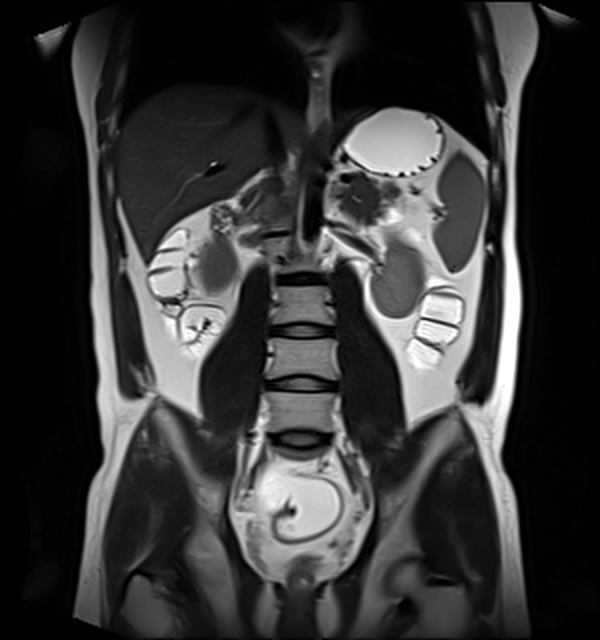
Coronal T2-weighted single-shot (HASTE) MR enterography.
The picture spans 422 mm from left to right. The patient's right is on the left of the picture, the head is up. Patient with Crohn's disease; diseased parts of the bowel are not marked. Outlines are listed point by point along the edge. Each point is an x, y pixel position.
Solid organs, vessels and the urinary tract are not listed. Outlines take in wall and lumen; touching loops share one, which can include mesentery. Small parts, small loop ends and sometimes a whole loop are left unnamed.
Seen on this image: the stomach on the left side, the duodenum on the right side, the small intestine on the right side, the cecum on the right side, the ascending colon on the right side, the descending colon on the left side, the sigmoid colon and the rectum.
The stomach lies at outline 382,106 417,108 431,114 441,124 445,147 433,167 411,177 384,177 358,167 342,155 342,134 356,120.
Duodenum: outline 218,202 235,204 233,221 229,231 223,235 216,235 210,229 210,208.
The small intestine lies at outline 184,304 213,304 221,306 227,314 215,337 203,346 199,355 192,355 185,341 178,343 178,316.
The cecum lies at outline 156,300 181,304 175,335 168,335 164,331.
Ascending colon: outline 176,228 189,228 197,234 197,261 189,270 189,293 185,301 162,301 154,299 146,287 146,262 154,255 158,244.
The descending colon lies at outline 430,274 447,278 461,294 465,300 465,317 459,337 445,350 441,361 429,371 416,371 408,363 406,342 412,337 418,306.
Sigmoid colon: outline 272,464 283,464 296,474 311,476 299,484 289,500 289,509 277,513 270,511 258,495 258,482 264,470.
Rectum: outline 312,476 329,478 341,488 343,515 333,529 315,539 282,543 272,533 272,518 274,514 290,509 290,500 300,484.